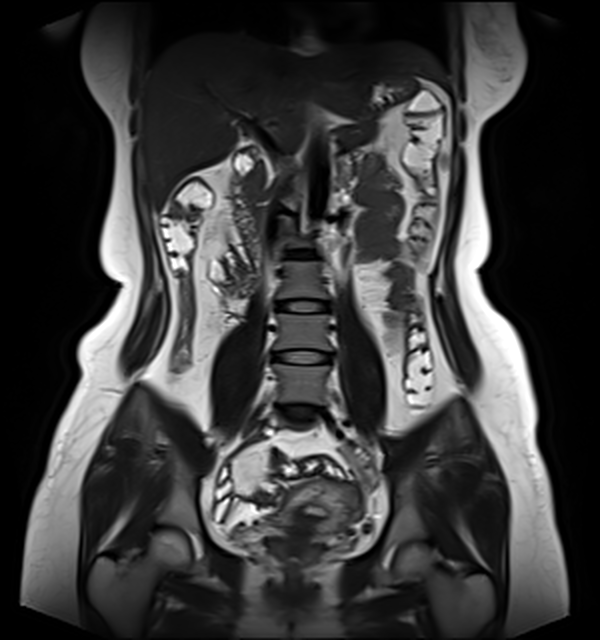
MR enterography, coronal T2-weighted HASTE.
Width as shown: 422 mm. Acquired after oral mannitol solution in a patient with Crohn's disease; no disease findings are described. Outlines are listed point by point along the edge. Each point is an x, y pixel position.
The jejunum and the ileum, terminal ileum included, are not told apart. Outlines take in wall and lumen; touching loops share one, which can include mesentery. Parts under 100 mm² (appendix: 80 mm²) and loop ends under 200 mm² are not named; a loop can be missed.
This slice shows the stomach, the duodenum to the right of the midline, the small intestine on both sides of the midline, the ascending colon to the right of the midline, the transverse colon on both sides of the midline, the descending colon to the left of the midline and the sigmoid colon.
{"stomach": "outline (376, 72) (405, 74) (417, 80) (419, 89) (373, 119) (354, 119) (336, 113) (318, 105) (314, 99) (320, 88) (339, 88)", "duodenum": "outline (242, 146) (257, 148) (255, 169) (241, 183) (263, 238) (265, 259) (261, 275) (254, 273) (230, 221) (228, 186) (234, 175) (230, 167) (230, 154)", "small intestine": "outline (230, 228) (235, 230) (247, 258) (243, 267) (257, 276) (257, 285) (249, 295) (241, 299) (227, 296) (231, 309) (239, 316) (235, 325) (226, 325) (220, 319) (222, 314) (208, 289) (208, 262) (222, 255) (226, 247) (226, 232); outline (226, 456) (231, 458) (231, 493) (253, 500) (254, 506) (275, 508) (275, 513) (258, 519) (251, 529) (245, 521) (240, 521) (229, 531) (214, 523) (214, 482); outline (340, 152) (355, 154) (356, 164) (361, 164) (368, 152) (383, 152) (385, 165) (395, 168) (403, 180) (397, 192) (405, 198) (403, 217) (397, 222) (401, 251) (389, 261) (381, 257) (371, 263) (356, 261) (356, 218) (364, 206) (361, 203) (354, 205) (348, 194) (360, 183) (360, 176) (356, 173) (351, 181) (338, 179); outline (392, 262) (399, 262) (413, 270) (413, 293) (417, 294) (411, 302) (411, 309) (403, 318) (407, 331) (403, 338) (403, 351) (397, 357) (388, 355) (388, 348) (384, 343) (388, 326) (382, 317) (384, 312) (390, 311) (386, 307) (386, 294) (392, 283) (382, 275) (382, 270)", "ascending colon": "outline (162, 214) (178, 220) (201, 220) (201, 229) (195, 234) (197, 253) (193, 258) (193, 285) (197, 306) (193, 361) (189, 371) (181, 375) (172, 375) (166, 369) (166, 356) (172, 349) (178, 321) (178, 280) (166, 263) (166, 254) (158, 233)", "transverse colon": "outline (194, 176) (203, 178) (213, 190) (213, 207) (200, 211) (195, 219) (178, 219) (168, 215) (166, 210) (172, 207) (176, 190); outline (422, 90) (427, 90) (433, 96) (437, 102) (437, 107) (433, 109) (410, 109) (408, 107) (414, 96) (417, 96)", "descending colon": "outline (438, 106) (447, 110) (447, 131) (437, 150) (439, 227) (427, 261) (416, 269) (404, 247) (412, 206) (418, 198) (410, 176) (398, 165) (398, 152) (406, 139) (406, 124) (402, 116) (408, 110) (433, 110); outline (416, 296) (423, 300) (423, 317) (433, 352) (435, 389) (427, 393) (406, 393) (402, 389) (404, 338) (408, 331) (404, 318) (410, 313)", "sigmoid colon": "outline (274, 446) (281, 448) (286, 456) (294, 458) (325, 454) (343, 466) (345, 479) (332, 481) (321, 475) (303, 479) (276, 477) (272, 475) (268, 465) (268, 452); outline (428, 392) (431, 394) (431, 399) (427, 404) (427, 409) (419, 417) (412, 417) (408, 413) (408, 404) (404, 396) (406, 394) (427, 394)"}